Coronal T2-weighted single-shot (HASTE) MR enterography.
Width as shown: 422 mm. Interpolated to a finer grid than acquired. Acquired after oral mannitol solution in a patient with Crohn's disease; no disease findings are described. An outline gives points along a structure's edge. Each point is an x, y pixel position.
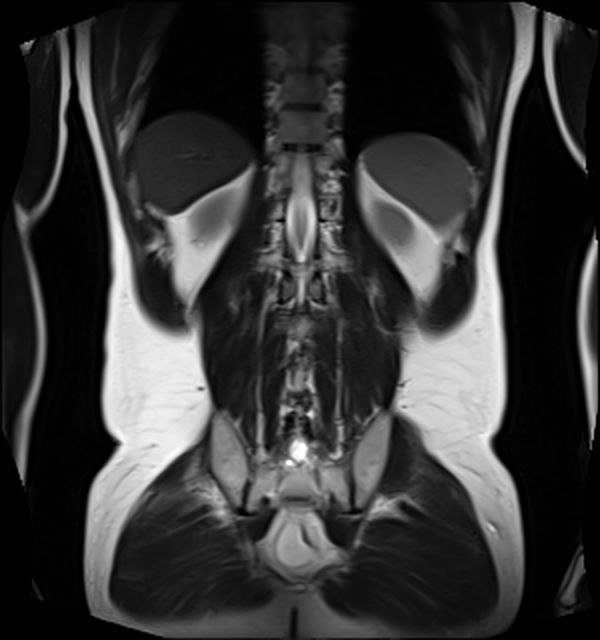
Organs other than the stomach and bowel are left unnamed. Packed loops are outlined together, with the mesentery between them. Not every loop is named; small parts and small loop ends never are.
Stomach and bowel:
- Rectum: outline 290,518 303,524 309,541 317,550 315,559 309,565 295,569 284,567 274,557 276,532 282,522